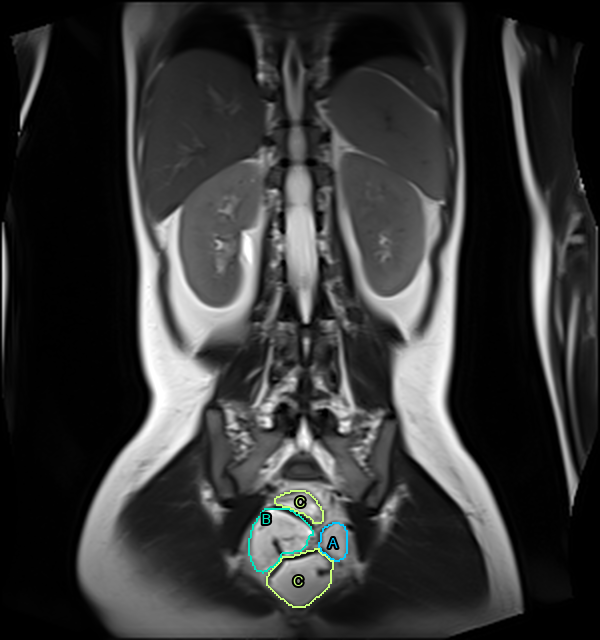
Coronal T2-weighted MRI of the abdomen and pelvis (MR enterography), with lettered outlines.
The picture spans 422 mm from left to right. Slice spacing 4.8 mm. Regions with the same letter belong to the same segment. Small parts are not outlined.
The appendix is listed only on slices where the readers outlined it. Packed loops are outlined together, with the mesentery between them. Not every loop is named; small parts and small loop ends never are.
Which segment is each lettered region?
A: sigmoid colon
B: small intestine
C: rectum